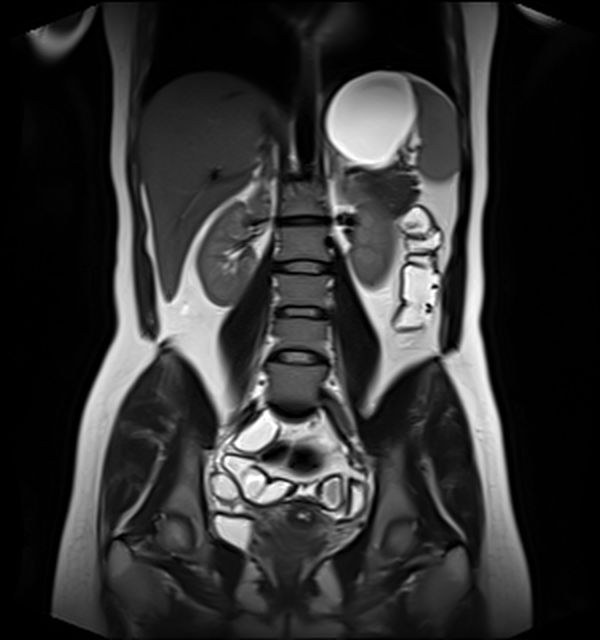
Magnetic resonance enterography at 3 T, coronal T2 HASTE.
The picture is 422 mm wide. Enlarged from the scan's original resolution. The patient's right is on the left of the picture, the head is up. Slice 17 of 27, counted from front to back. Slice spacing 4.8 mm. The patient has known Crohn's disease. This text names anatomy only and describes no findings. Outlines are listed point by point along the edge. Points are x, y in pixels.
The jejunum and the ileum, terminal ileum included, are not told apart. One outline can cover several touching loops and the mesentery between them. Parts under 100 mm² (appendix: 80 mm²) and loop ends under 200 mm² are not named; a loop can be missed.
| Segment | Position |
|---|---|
| stomach | outline 374,68 393,68 407,74 419,106 417,123 401,150 401,159 379,171 352,165 328,143 322,129 322,112 334,90 350,76 |
| small intestine | outline 226,452 229,453 223,456 223,469 237,486 237,499 231,503 218,501 210,489 210,476 222,465 222,456 |
| descending colon | outline 416,204 431,212 443,232 443,243 437,250 441,283 431,321 415,341 402,345 390,325 400,301 400,268 406,257 404,234 398,222 |
| sigmoid colon | outline 262,410 269,410 277,420 278,440 285,440 292,446 307,444 325,454 325,465 316,478 341,474 344,480 353,476 367,484 369,505 357,519 346,515 347,503 337,511 328,511 315,499 256,507 238,497 236,482 222,467 224,456 238,453 232,447 232,438, not counting the area inside outline 256,462 263,462 264,464 269,464 270,466 279,466 280,464 283,464 285,466 285,469 290,474 293,474 296,478 313,478 313,479 311,481 298,481 296,483 295,481 288,479 287,477 272,477 263,467 260,467 |